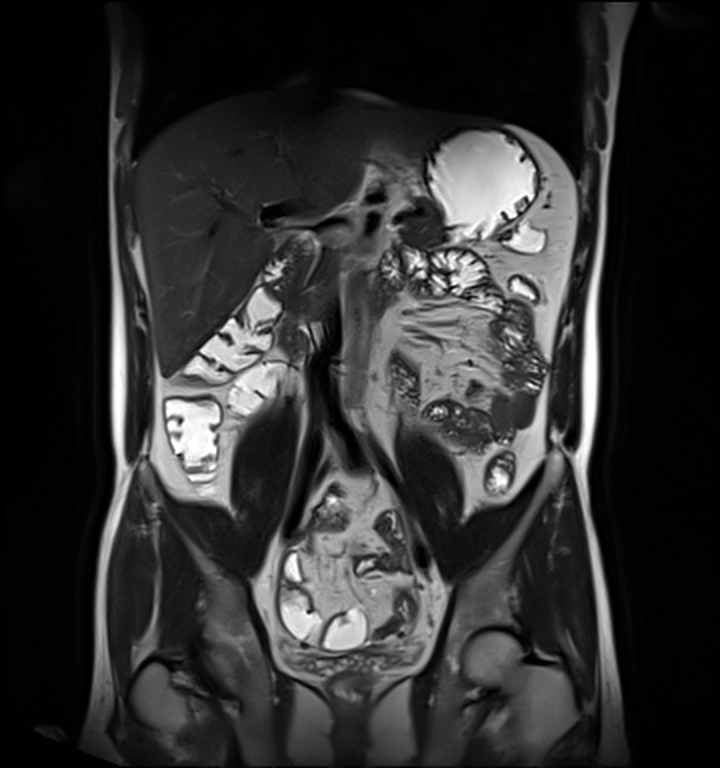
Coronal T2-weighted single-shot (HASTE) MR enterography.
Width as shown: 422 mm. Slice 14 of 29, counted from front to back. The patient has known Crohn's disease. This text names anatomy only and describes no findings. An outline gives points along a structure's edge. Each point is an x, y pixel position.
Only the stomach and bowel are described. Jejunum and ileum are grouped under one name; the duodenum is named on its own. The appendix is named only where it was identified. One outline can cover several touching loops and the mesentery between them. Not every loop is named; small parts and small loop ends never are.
The stomach lies at outline 464,126 501,126 517,134 539,164 541,189 529,209 495,237 452,243 446,239 440,210 424,185 422,164 440,138.
Duodenum, 3 separate parts: outline 298,228 311,230 321,249 313,261 308,263 298,259 295,262 282,303 258,285 260,272 266,260; outline 282,318 313,318 323,326 319,347 301,369 288,361 288,354 278,343 278,326; outline 398,244 417,248 417,253 407,264 403,287 385,309 376,313 370,305 370,282 380,256.
Small bowel, 4 separate parts: outline 258,360 287,360 301,374 299,387 293,393 266,401 249,417 236,417 226,405 230,382; outline 294,548 297,548 301,560 305,578 303,587 309,592 315,609 326,620 342,610 359,606 373,632 394,615 392,604 396,592 407,590 413,594 419,610 411,633 405,637 392,633 381,639 370,639 363,647 347,653 332,653 302,645 282,627 274,601 280,560; outline 386,510 395,510 401,516 411,571 400,571 395,575 374,571 356,577 350,563 352,554 379,556 392,551 382,545 372,531 374,520; outline 454,244 477,252 487,262 493,281 506,294 537,302 533,306 535,341 549,364 531,423 520,429 509,445 492,443 483,453 456,451 433,421 396,401 388,369 390,358 399,354 417,370 422,406 438,398 465,402 464,390 470,380 481,382 488,390 506,391 500,362 490,351 490,314 455,297 416,299 404,285 408,264 418,250.
The ascending colon appears in 2 parts: outline 200,392 215,396 223,410 217,471 207,493 186,479 162,427 162,400 166,396; outline 232,314 237,314 250,328 271,328 273,343 261,359 236,373 225,385 172,385 174,374 184,362.
The transverse colon lies in 3 separate regions: outline 256,286 283,306 281,319 271,327 250,327 238,315 240,306; outline 520,220 539,228 535,234 537,253 533,255 506,251 498,243 498,236; outline 514,274 527,276 537,286 539,301 516,297 508,291 506,282.
The descending colon lies at outline 502,452 515,454 515,479 505,493 492,495 484,491 482,485 484,466 492,456.
The sigmoid colon lies at outline 332,482 337,482 343,490 341,503 347,508 349,521 341,531 324,529 314,531 308,537 306,526 312,508.
The rectum is seen at outline 340,674 363,676 369,695 361,703 348,703 330,695 326,686.